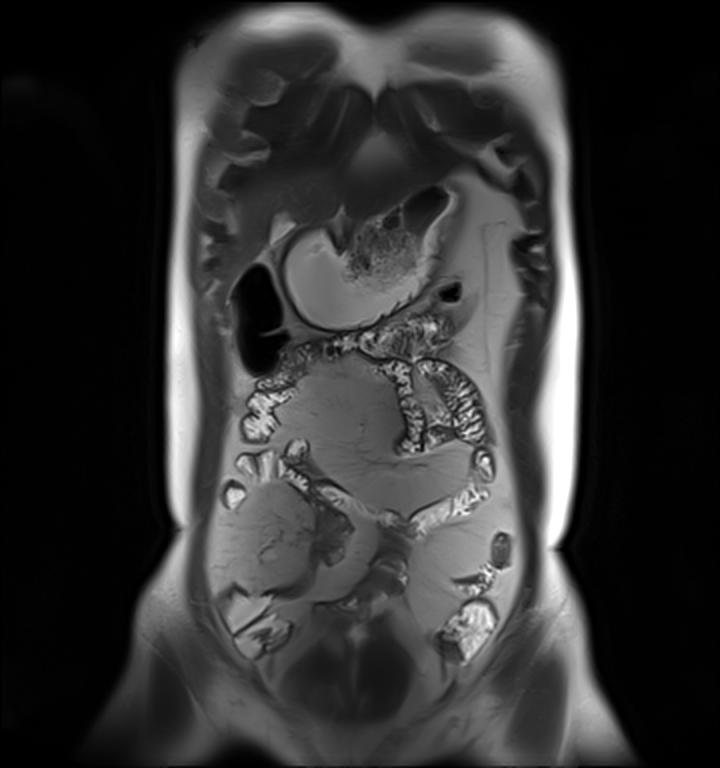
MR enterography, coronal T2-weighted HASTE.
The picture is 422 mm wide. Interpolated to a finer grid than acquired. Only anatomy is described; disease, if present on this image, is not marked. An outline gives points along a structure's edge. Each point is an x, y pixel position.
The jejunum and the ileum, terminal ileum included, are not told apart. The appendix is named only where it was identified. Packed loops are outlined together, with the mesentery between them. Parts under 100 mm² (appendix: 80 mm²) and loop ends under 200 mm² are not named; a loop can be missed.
The slice passes through the stomach on both sides of the midline, the small bowel on both sides of the midline and the transverse colon on both sides of the midline.
{"stomach": "outline 434,182 457,184 465,207 461,227 447,248 431,287 417,301 369,329 332,333 304,323 294,313 278,275 278,262 288,236 294,230 318,224 339,234 346,224 391,206", "small bowel": "outline 446,344 443,357 477,384 483,398 485,415 493,432 491,449 495,458 495,479 489,486 491,495 465,521 442,525 419,541 408,539 409,579 405,589 399,595 376,597 369,604 367,613 349,627 330,631 320,629 314,623 312,606 316,602 347,596 368,573 370,560 380,543 376,520 358,513 353,505 348,507 345,511 353,524 353,533 345,543 337,542 345,554 343,559 338,559 331,567 326,565 317,583 305,595 281,605 270,605 253,620 261,620 275,608 293,622 287,643 257,659 242,657 232,643 234,634 226,629 226,620 208,602 219,598 232,582 241,586 240,592 252,594 299,584 302,568 318,546 312,545 312,506 283,479 274,479 265,485 248,483 247,497 237,509 230,511 222,505 220,494 226,480 238,477 234,458 242,452 253,454 264,448 281,452 292,438 305,438 309,442 311,463 322,476 361,498 372,510 381,512 391,508 402,516 409,516 416,508 457,492 470,475 472,446 461,439 452,439 425,453 396,455 392,446 402,433 404,422 394,384 378,373 374,365 389,364 392,360 415,364 424,358 435,358, not counting the area inside outline 414,366 419,368 419,375 435,388 439,396 437,411 428,411 418,399 416,384 412,381; outline 318,342 319,351 333,361 316,359 307,366 295,384 293,397 275,408 279,425 267,443 244,443 240,437 240,418 246,411 246,398 252,393 256,380 279,372 306,344; outline 498,532 511,534 511,563 505,569 496,569 495,579 477,594 478,598 489,598 495,604 497,621 491,637 481,649 465,665 456,665 436,649 436,634 446,623 446,618 472,598 459,585 450,583 448,578 481,574 484,564 490,561 492,540", "transverse colon": "outline 254,262 271,270 285,306 285,325 293,339 307,342 285,367 259,379 242,369 230,307 232,286; outline 452,282 461,284 463,293 459,299 466,306 472,298 475,300 475,309 467,323 447,338 447,343 435,357 424,357 415,363 406,363 403,359 370,363 359,349 350,349 335,359 328,359 320,351 320,342 332,336 357,336 362,330 373,330 376,326 409,324 412,312 427,312 432,307 432,294"}